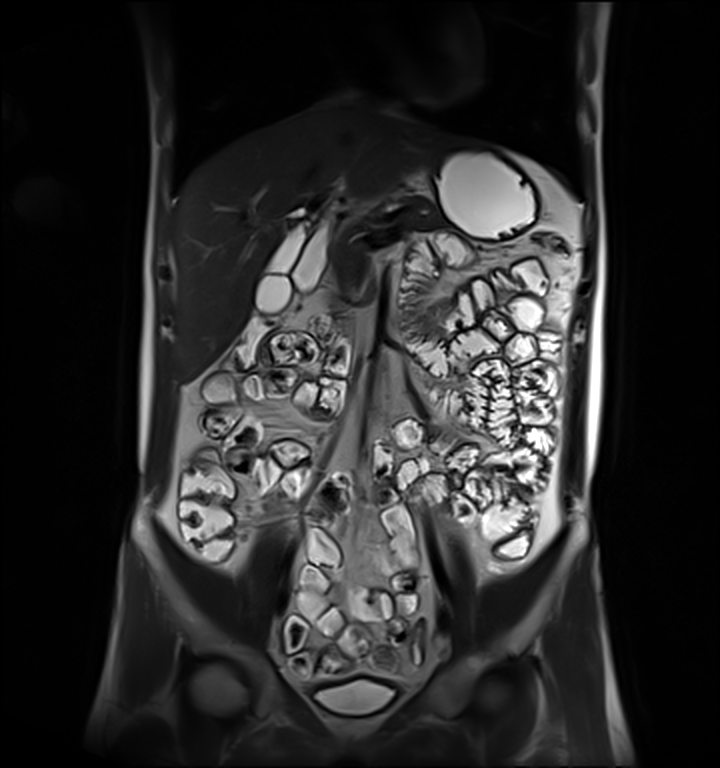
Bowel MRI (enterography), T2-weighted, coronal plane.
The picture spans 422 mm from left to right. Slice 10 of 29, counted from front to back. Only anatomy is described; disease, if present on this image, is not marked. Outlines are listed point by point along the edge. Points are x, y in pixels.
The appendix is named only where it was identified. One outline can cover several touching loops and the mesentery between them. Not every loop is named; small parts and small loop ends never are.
The slice passes through the stomach on the patient's left, the duodenum, the small intestine on both sides of the midline, the cecum on the patient's right, the ascending colon on the patient's right, the transverse colon on both sides of the midline, the descending colon on the patient's left and the sigmoid colon on the patient's left.
The stomach lies at outline 458,148 497,150 521,166 533,180 541,196 541,211 539,219 525,233 501,243 478,243 444,219 430,176 438,162.
Duodenum: outline 320,214 333,216 335,235 329,246 327,269 317,289 309,295 302,295 290,281 290,270 312,222.
Small intestine, 3 separate parts: outline 320,314 333,318 335,327 349,338 353,348 347,405 331,421 314,421 289,397 243,402 243,411 263,426 261,447 284,436 307,444 319,480 309,497 299,503 277,493 258,497 249,483 224,467 216,442 200,429 198,420 204,411 200,384 218,369 236,344 253,346 274,328 305,330 310,320; outline 524,294 543,302 545,323 563,336 557,364 561,387 553,420 555,449 549,458 547,487 533,500 535,511 513,533 492,543 480,535 475,525 458,525 445,507 414,507 419,607 409,618 409,627 401,632 407,638 405,643 395,649 380,647 369,659 356,661 343,673 300,671 282,651 280,628 286,616 296,611 298,574 306,561 304,532 310,520 317,520 328,511 320,488 332,472 351,476 351,499 349,511 333,532 343,552 343,563 330,571 329,577 342,590 358,586 390,589 388,576 380,569 388,551 388,536 380,523 380,506 374,495 372,444 376,440 387,442 390,428 402,418 417,418 424,405 422,392 428,376 412,363 402,345 406,324 433,306 431,319 437,329 455,334 464,326 473,326 478,314, excluding the area inside outline 438,420 447,420 456,430 461,430 462,432 467,432 468,434 477,434 478,436 483,436 484,438 491,440 495,444 495,449 492,449 491,451 482,451 482,446 477,441 464,439 459,433 456,433 455,431 440,425, outline 392,446 397,448 400,452 415,452 415,455 410,455 409,457 404,457 401,461 396,461 396,454 394,453, outline 374,624 385,624 385,643 383,645 376,645 374,641 374,634 372,633 and outline 312,628 315,628 324,638 329,638 331,645 312,653 306,647; outline 436,232 457,234 477,252 477,257 465,267 444,267 441,275 419,294 413,307 402,309 398,305 400,278 412,271 408,250 414,240.
The cecum is seen at outline 178,498 197,498 205,502 209,506 209,521 218,530 235,536 237,545 227,563 214,565 192,555 176,525.
Ascending colon: outline 204,446 219,454 221,465 237,484 237,499 233,502 237,521 229,531 218,529 210,521 210,506 205,501 178,497 176,493 180,472 190,456.
The transverse colon appears in 3 parts: outline 254,316 273,320 275,325 263,339 252,343 246,337 246,328; outline 524,256 539,256 545,264 551,280 545,299 524,293 478,313 473,325 464,325 455,333 438,329 432,319 432,308 438,300 453,298 454,290 470,276 483,274 494,266 507,266; outline 536,230 561,236 569,244 569,257 550,253 532,243 530,236.
The descending colon is seen at outline 532,512 539,519 529,553 519,561 508,563 501,573 490,573 486,564 492,555 492,544 517,532.
The sigmoid colon occupies outline 420,616 427,624 425,659 421,665 414,665 408,653 408,638 402,632.